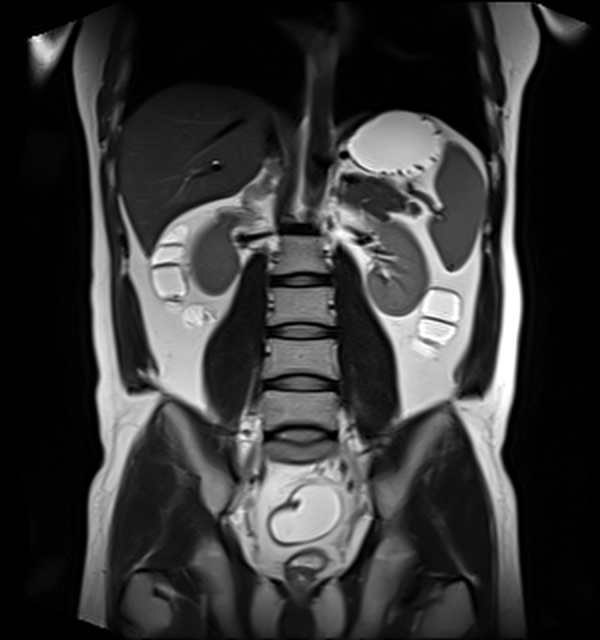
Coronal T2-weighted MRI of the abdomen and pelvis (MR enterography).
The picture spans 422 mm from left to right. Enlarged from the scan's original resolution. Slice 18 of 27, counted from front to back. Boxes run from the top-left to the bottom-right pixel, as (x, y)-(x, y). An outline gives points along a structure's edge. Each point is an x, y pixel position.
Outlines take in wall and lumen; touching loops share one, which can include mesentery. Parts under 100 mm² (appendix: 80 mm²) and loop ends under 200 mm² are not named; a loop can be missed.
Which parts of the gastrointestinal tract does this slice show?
The slice passes through the stomach on the left side, the jejunum/ileum on the right side, the ascending colon on the right side, the descending colon on the left side and the rectum.
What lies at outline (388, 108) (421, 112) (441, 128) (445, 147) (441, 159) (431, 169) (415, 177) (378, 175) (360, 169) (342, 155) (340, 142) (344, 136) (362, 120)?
Stomach.
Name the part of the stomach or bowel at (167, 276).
Ascending colon.
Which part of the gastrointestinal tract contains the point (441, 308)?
Descending colon.
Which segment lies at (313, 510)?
Rectum.
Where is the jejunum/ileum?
Box (182, 302)-(215, 327).